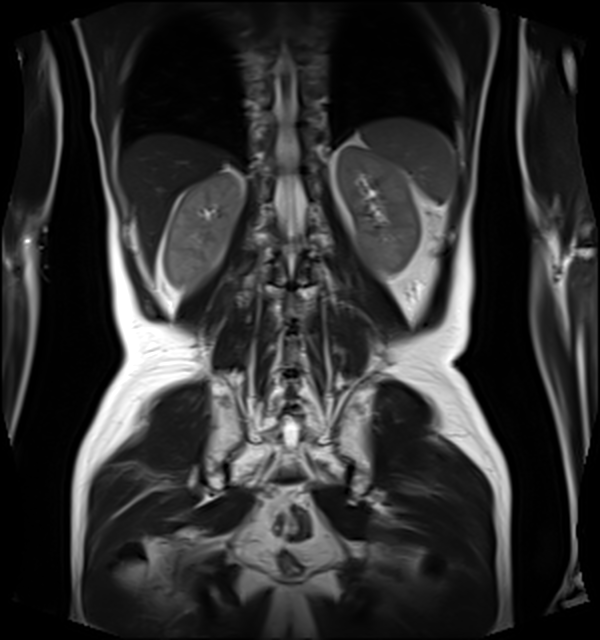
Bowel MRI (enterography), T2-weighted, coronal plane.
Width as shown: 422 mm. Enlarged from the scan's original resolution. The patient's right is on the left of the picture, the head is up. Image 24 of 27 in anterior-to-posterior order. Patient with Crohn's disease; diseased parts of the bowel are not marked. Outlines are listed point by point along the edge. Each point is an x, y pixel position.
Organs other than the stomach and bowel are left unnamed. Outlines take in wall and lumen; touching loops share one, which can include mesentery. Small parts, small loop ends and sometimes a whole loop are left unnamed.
This slice shows the rectum.
Bowel segments:
- Rectum: outline 298,508 307,510 311,516 313,537 301,543 290,543 283,535 274,535 272,528 281,526 284,522 287,524 294,510; outline 282,548 289,550 305,566 305,573 293,581 284,579 276,567 276,552